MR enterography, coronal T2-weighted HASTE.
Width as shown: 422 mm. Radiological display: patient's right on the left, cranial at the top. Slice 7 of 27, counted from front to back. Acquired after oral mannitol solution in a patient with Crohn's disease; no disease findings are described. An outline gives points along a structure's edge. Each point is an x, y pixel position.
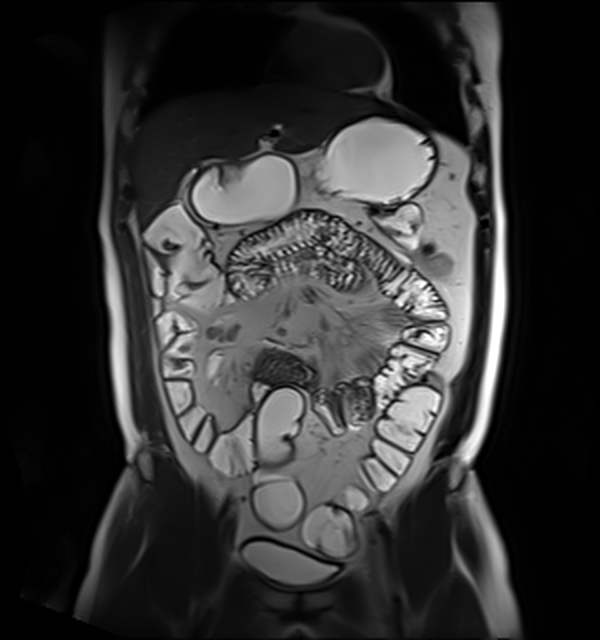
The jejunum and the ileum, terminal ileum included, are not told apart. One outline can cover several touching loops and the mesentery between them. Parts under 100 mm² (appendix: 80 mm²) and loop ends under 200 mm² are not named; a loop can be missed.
{"stomach": "outline 262,152 287,156 297,166 299,201 293,211 271,223 235,227 212,227 202,221 188,203 192,178 210,164 243,162; outline 370,114 419,126 437,144 439,165 433,179 415,197 399,205 366,205 351,199 326,197 314,189 312,168 330,136 344,124", "small bowel": "outline 300,208 319,208 341,216 356,230 371,236 394,256 407,260 419,270 437,288 449,308 447,321 451,326 451,341 421,381 406,385 359,431 346,431 339,437 330,435 322,420 312,411 310,396 303,389 293,385 274,387 253,414 253,473 224,477 210,467 208,458 201,451 192,449 180,437 178,422 166,397 158,353 160,344 152,331 152,322 158,312 179,312 195,318 197,337 189,346 195,366 195,371 191,372 195,401 211,414 213,423 222,430 233,430 242,414 250,409 250,370 266,340 281,344 284,350 313,366 319,374 319,383 331,386 338,380 361,376 372,354 383,354 388,346 398,341 404,323 402,314 378,291 378,284 371,275 359,291 344,293 332,289 323,279 296,273 282,277 275,287 255,299 222,303 226,295 222,270 232,246 242,236 277,222; outline 214,348 221,348 223,363 217,377 212,379 206,373 206,356", "ascending colon": "outline 144,244 161,260 163,268 165,293 159,296 161,311 155,315 152,315 152,294", "transverse colon": "outline 174,202 179,202 188,214 201,222 213,242 215,261 221,268 225,286 225,295 215,307 172,299 166,291 166,266 162,254 142,237 142,232 148,229 154,218 167,212; outline 410,200 417,202 423,210 421,239 424,242 433,242 426,245 411,261 406,259 402,250 366,215 368,206 399,206", "descending colon": "outline 430,372 441,378 443,403 429,435 425,436 425,443 417,448 411,467 403,477 396,477 368,455 368,440 376,435 374,420 406,386 421,382; outline 430,244 435,244 437,251 447,254 453,262 451,271 445,277 430,277 416,263 418,254", "sigmoid colon": "outline 278,386 293,386 305,396 301,429 293,438 295,455 281,468 281,473 301,484 306,510 330,500 341,504 344,488 358,481 358,462 366,454 399,478 397,485 387,493 372,489 369,507 353,514 359,545 357,551 345,559 332,559 308,549 300,539 297,525 285,531 270,531 252,513 250,490 256,469 254,414 262,400"}